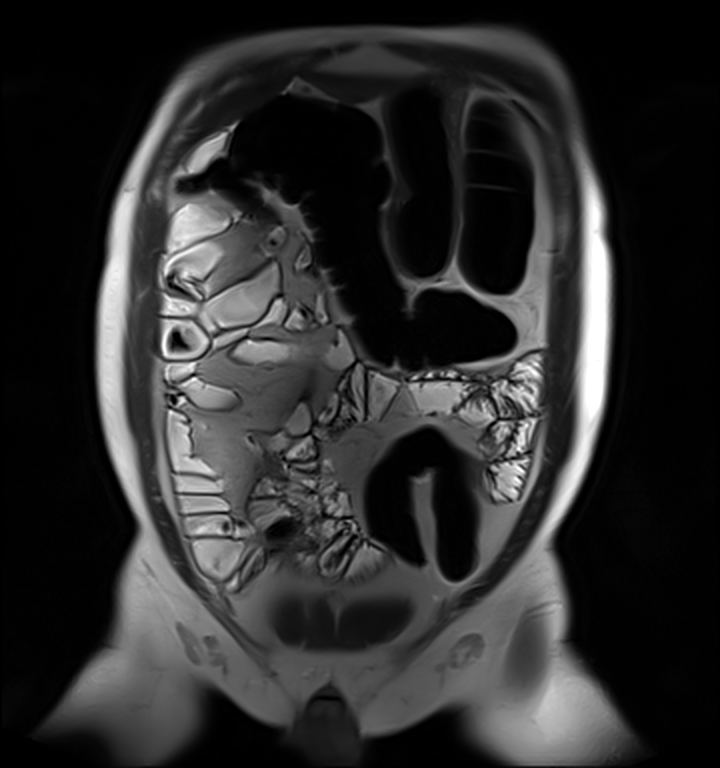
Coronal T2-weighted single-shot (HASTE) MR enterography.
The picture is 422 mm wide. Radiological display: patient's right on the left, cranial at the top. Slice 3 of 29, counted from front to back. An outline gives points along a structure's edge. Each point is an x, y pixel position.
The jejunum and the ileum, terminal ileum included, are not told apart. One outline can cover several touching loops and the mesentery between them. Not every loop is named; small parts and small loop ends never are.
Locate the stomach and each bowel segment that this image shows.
Seen on this image: the stomach on the left side, the small intestine (jejunum and ileum) on both sides, the transverse colon on both sides and the sigmoid colon.
The stomach occupies outline 432,74 455,74 467,84 467,99 457,112 461,122 463,207 451,236 445,269 433,277 414,279 400,269 388,233 388,210 398,179 390,151 392,122 388,104 402,88.
The small intestine (jejunum and ileum) is seen at outline 220,154 233,158 239,177 246,184 263,188 265,207 277,214 284,226 309,240 313,263 323,276 321,285 327,292 333,323 349,332 355,351 364,362 406,374 436,368 483,368 497,376 524,352 543,352 543,413 529,477 517,501 492,503 480,489 482,464 476,449 480,432 475,427 455,417 420,415 410,407 406,396 400,395 379,421 356,425 339,441 323,448 333,462 335,479 351,498 351,511 361,533 389,554 387,567 375,579 363,585 332,583 313,573 296,573 284,565 266,569 239,595 226,597 196,569 176,509 164,447 166,388 160,373 162,362 156,353 156,280 172,216 184,204 215,210 223,220 222,226 233,220 231,227 217,236 225,250 217,269 226,280 247,274 262,261 252,238 238,225 240,218 250,216 222,195 219,187 182,189 172,181 178,172 199,174, excluding the area inside outline 288,272 294,278 307,278 317,286 307,299 292,299 288,295 and outline 302,336 319,336 319,361 335,374 335,381 319,401 309,395 300,397 277,427 249,432 249,439 257,440 263,450 263,469 245,496 243,513 236,515 224,493 224,476 198,451 198,440 208,431 208,416 239,410 242,396 229,385 206,379 200,373 200,364 208,356 223,356 246,368 285,366 300,357.
The transverse colon lies at outline 284,96 353,106 379,124 383,159 391,176 387,197 379,208 381,239 405,288 408,304 420,290 432,286 472,291 456,267 464,207 464,124 474,100 493,98 503,104 531,170 529,203 535,222 527,271 519,289 507,297 479,296 503,310 513,322 517,343 509,355 495,361 428,367 417,373 382,367 364,357 352,331 352,318 342,309 328,272 316,261 314,230 300,204 282,197 279,189 262,183 259,177 252,179 242,173 238,167 240,158 232,151 236,128.
The sigmoid colon occupies outline 426,424 439,426 479,464 475,482 479,496 479,563 461,583 448,583 436,565 429,473 411,480 415,519 427,560 421,569 402,563 372,539 364,521 364,486 386,446 396,436.